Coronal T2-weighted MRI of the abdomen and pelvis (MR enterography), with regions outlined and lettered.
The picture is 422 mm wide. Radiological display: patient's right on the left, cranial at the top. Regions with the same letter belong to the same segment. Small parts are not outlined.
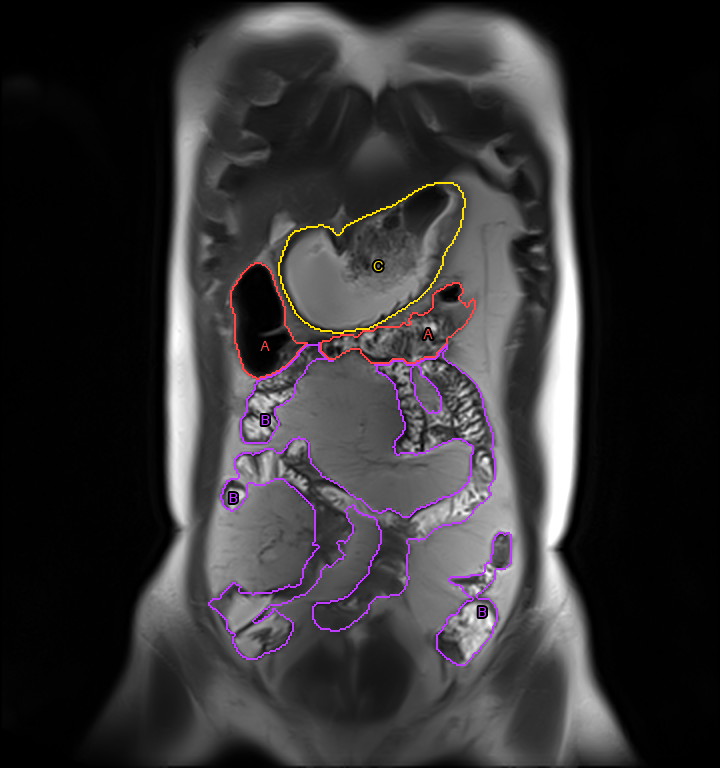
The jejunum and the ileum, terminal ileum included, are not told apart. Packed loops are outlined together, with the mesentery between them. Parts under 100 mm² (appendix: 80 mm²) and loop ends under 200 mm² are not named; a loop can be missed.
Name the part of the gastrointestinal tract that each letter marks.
A: transverse colon
B: small bowel
C: stomach